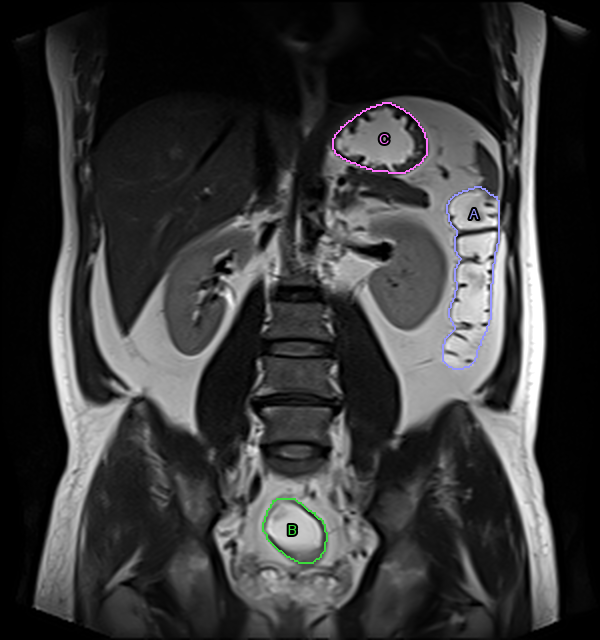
MR enterography, coronal T2-weighted HASTE, with regions outlined and lettered.
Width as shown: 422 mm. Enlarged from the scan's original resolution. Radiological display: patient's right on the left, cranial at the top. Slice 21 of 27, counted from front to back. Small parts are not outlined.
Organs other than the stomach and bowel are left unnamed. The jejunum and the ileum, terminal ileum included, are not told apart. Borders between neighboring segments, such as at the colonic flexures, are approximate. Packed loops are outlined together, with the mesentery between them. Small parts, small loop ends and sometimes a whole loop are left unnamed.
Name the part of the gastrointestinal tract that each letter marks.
A: descending colon
B: rectum
C: stomach